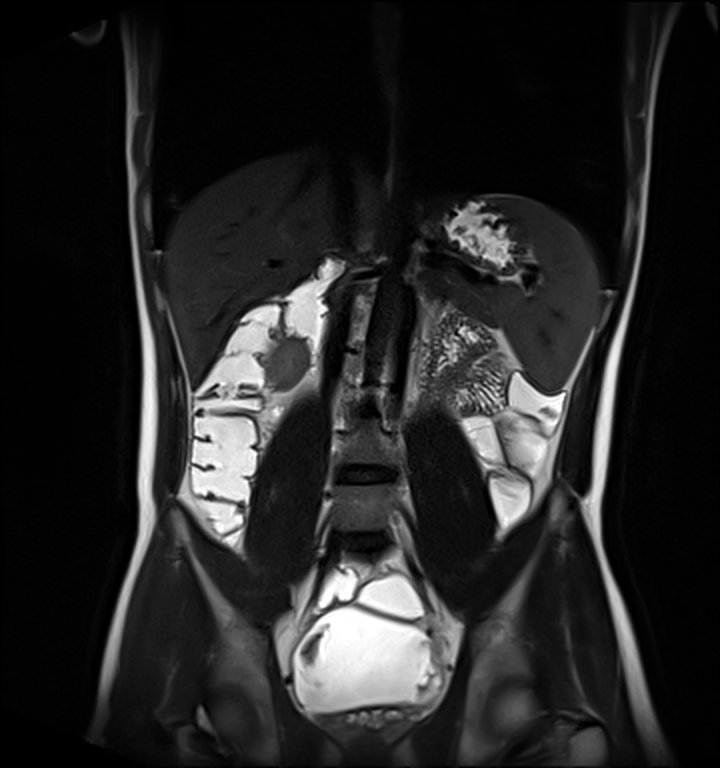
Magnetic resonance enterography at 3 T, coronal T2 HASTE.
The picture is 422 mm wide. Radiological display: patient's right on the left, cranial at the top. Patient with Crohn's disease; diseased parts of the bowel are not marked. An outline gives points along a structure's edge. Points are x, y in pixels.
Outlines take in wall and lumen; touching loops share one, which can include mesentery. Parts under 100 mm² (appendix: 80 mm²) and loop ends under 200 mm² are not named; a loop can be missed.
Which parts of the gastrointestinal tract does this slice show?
Seen on this image: the stomach on the patient's left, the duodenum, the small intestine on both sides of the midline, the cecum on the patient's right, the ascending colon on the patient's right, the descending colon on the patient's left and the sigmoid colon.
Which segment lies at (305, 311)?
Duodenum.
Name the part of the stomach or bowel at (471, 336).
Small intestine.
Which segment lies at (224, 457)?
Ascending colon.
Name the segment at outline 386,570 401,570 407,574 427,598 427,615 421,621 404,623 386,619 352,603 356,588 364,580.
Sigmoid colon.
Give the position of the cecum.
Outline 240,504 245,506 243,537 237,547 230,547 212,531 208,518 229,516.